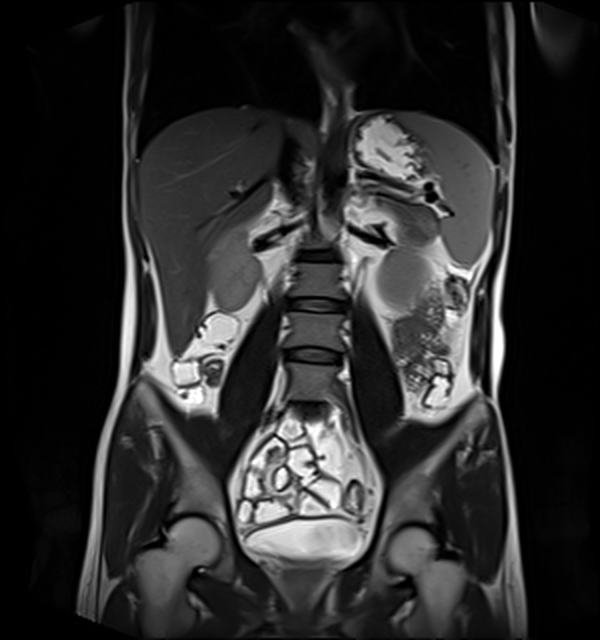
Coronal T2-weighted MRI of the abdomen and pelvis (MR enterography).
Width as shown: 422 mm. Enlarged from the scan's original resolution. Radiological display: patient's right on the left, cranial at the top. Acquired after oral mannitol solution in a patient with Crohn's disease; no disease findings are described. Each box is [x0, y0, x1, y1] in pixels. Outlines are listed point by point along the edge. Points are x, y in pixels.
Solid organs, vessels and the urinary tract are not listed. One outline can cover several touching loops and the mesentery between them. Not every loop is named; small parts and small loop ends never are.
The slice passes through the stomach to the left of the midline, the small intestine on both sides of the midline, the cecum to the right of the midline, the ascending colon to the right of the midline, the transverse colon to the left of the midline, the descending colon to the left of the midline and the sigmoid colon to the left of the midline.
Stomach: box [352, 112, 427, 189].
Small intestine, 3 separate parts: box [200, 358, 225, 387]; outline 290,402 301,412 302,418 319,412 322,404 327,408 327,427 335,432 343,450 341,505 325,515 296,517 292,513 261,525 251,521 242,523 236,510 242,497 242,478 248,460 258,444 274,431 278,414, minus the area inside outline 272,460 283,460 283,461 271,472 271,489 275,492 275,495 268,495 267,497 264,497 264,494 266,493 266,486 264,485 264,478 266,477 266,468 268,467 268,464; box [390, 284, 443, 393].
The cecum is seen at box [172, 372, 205, 407].
The ascending colon is seen at outline 214,308 239,318 239,331 233,343 221,355 206,357 199,366 199,371 172,377 172,358 186,349 196,326.
Transverse colon: box [444, 306, 459, 329].
The descending colon lies in 2 separate regions: outline 438,352 447,356 451,364 453,387 445,403 422,403 422,396 432,375 430,364; box [444, 262, 477, 309].
The sigmoid colon is seen at box [340, 480, 365, 515].